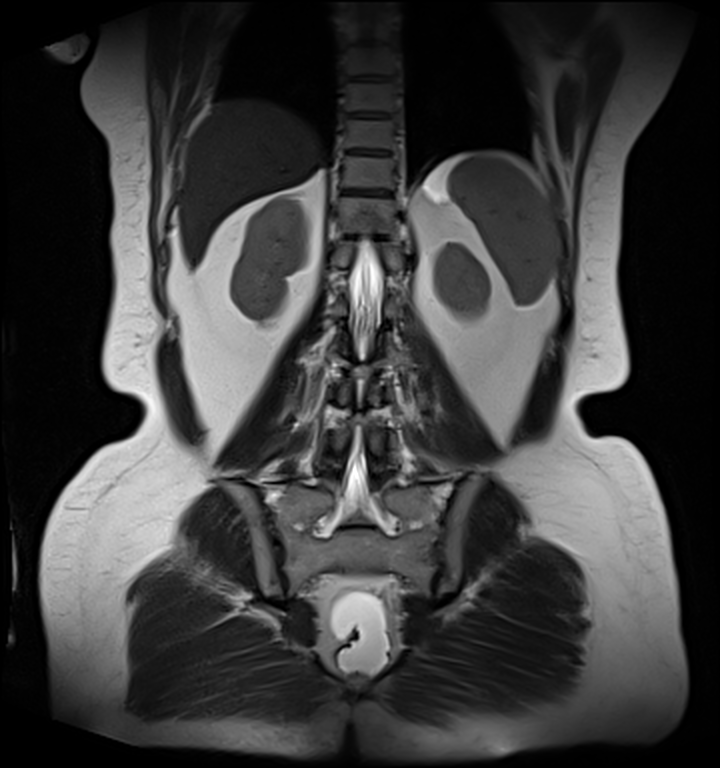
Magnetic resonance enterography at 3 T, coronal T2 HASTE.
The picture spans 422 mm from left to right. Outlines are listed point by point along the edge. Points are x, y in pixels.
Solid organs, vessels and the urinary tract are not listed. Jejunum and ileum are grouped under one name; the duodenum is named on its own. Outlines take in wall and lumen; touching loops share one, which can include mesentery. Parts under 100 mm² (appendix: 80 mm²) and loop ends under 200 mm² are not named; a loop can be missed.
Gastrointestinal tract on this slice:
- Stomach: outline 458,152 473,155 460,159 447,174 449,203 430,203 422,197 422,182 448,156
- Sigmoid colon: outline 344,588 371,592 383,600 383,607 352,631 345,641 336,641 328,633 330,602 334,594
- Rectum: outline 384,606 389,618 389,659 383,673 377,679 346,675 338,669 334,652